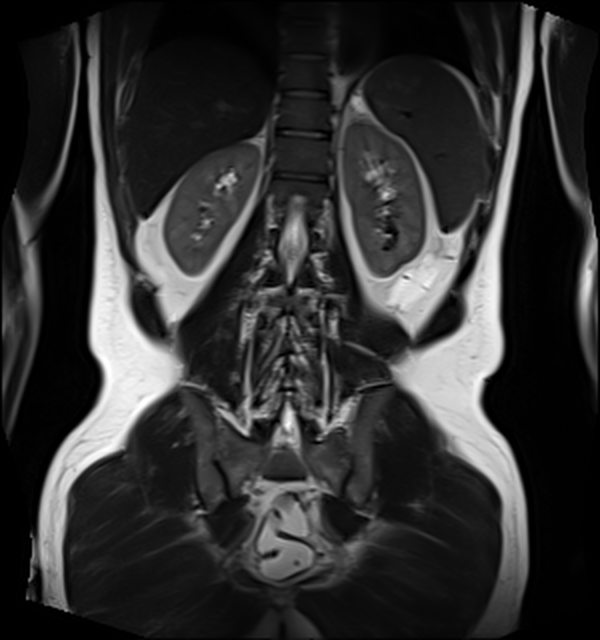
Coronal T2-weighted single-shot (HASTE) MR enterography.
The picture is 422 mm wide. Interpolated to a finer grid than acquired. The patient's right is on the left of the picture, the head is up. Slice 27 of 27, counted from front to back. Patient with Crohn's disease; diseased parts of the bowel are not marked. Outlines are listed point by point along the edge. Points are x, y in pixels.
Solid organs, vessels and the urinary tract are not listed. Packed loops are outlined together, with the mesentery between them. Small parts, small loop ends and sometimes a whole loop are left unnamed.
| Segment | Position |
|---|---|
| stomach | outline 358,88 363,90 363,101 371,110 369,113 356,113 350,105 |
| descending colon | outline 424,254 437,258 437,277 433,285 407,311 388,307 388,290 394,278 |
| rectum | outline 286,492 297,494 307,510 311,522 307,541 315,550 315,563 305,573 276,583 258,573 258,556 252,542 262,516 272,507 272,502 |